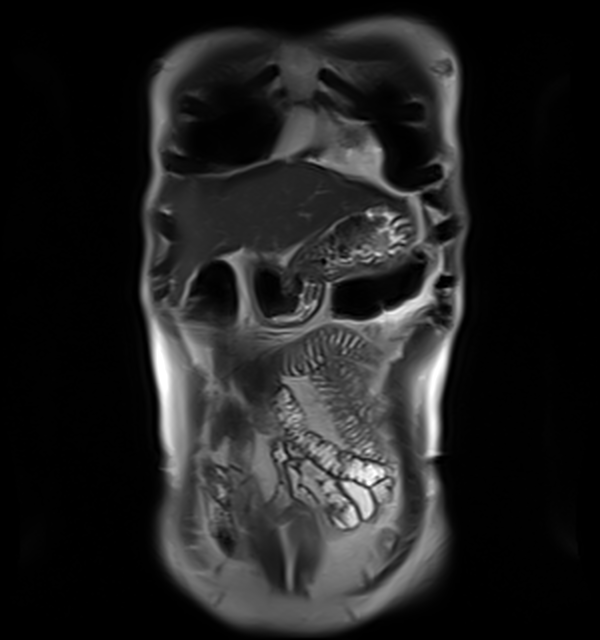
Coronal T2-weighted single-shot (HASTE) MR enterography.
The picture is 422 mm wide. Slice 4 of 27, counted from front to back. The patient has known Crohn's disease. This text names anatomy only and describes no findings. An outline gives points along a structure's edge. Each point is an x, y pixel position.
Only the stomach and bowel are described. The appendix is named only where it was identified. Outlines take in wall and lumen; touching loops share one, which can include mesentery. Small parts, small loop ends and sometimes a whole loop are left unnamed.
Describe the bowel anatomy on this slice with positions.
This slice shows the stomach on both sides of the midline, the small intestine on both sides of the midline, the transverse colon on both sides of the midline and the sigmoid colon on the patient's left.
The stomach lies at outline 380,202 387,202 413,216 415,237 407,247 371,271 344,273 330,279 321,309 301,327 266,325 254,315 244,272 234,261 236,256 249,256 287,268 290,256 295,256 306,242 321,234 338,218.
Small intestine: outline 326,324 351,328 363,334 379,352 373,363 359,365 371,374 371,385 365,395 370,400 385,396 389,406 389,415 377,424 373,433 383,448 387,467 395,480 393,499 382,505 373,519 348,529 335,541 324,539 315,509 304,509 291,521 263,533 254,533 234,517 233,529 253,540 257,555 245,561 230,557 210,531 210,522 204,517 206,498 200,488 208,489 202,477 202,462 209,458 214,464 227,466 232,461 230,448 234,438 222,439 217,449 212,451 208,443 210,422 228,400 235,400 245,410 253,434 249,475 257,478 259,493 267,502 266,498 278,483 278,472 270,457 270,440 277,438 280,432 264,433 256,427 254,422 260,406 248,399 248,378 262,358 271,358 276,350 287,348 308,332, excluding the area inside outline 286,374 307,376 317,391 327,396 327,405 335,427 347,449 340,449 335,443 306,427 306,414 300,402 285,383 280,383 280,376 and outline 304,480 313,480 319,486 325,498 325,507 320,505 318,496 304,483.
Transverse colon, 2 separate parts: outline 216,258 229,262 237,278 237,315 235,327 229,329 180,317 180,308 188,299 190,284 198,268; outline 420,242 437,244 439,257 433,273 425,278 421,291 413,299 408,299 393,311 384,311 365,321 338,319 328,313 332,280 350,274 371,274 401,258.
The sigmoid colon is seen at outline 382,530 391,530 397,534 397,545 389,555 380,553 378,549.